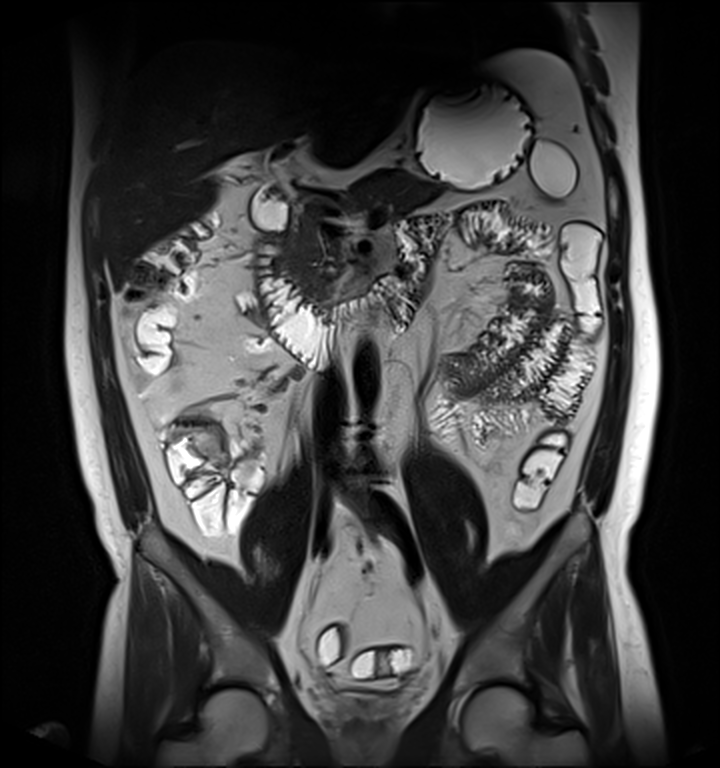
Coronal T2-weighted MRI of the abdomen and pelvis (MR enterography).
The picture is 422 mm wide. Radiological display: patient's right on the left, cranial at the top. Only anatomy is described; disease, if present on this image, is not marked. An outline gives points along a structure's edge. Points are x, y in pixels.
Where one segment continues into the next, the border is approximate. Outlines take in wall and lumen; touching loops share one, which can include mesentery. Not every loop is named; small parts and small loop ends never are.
The stomach is seen at outline 474,72 503,78 525,98 535,116 535,141 527,161 507,181 481,193 460,193 418,167 412,153 412,122 422,100 442,82.
Duodenum: outline 260,188 277,188 287,196 291,225 285,236 285,263 301,293 320,308 355,298 378,276 393,272 398,263 394,224 410,216 423,218 421,245 431,260 431,289 395,343 380,347 376,343 380,332 375,325 359,333 350,331 335,340 331,357 319,369 300,363 276,343 256,319 258,304 248,269 256,232 246,217 246,204.
The small bowel lies in 3 separate regions: outline 160,304 171,306 177,314 173,330 175,361 167,371 152,377 134,359 134,326 144,310; outline 186,414 207,416 221,422 227,428 230,442 243,438 248,442 259,442 263,448 265,483 237,533 224,531 215,537 206,537 190,515 188,502 180,491 188,478 198,472 227,476 232,460 220,449 213,431 191,425 184,427 180,420; outline 492,198 505,200 518,218 551,226 553,253 545,262 545,269 553,282 555,299 573,320 577,337 593,348 595,373 575,417 567,423 554,425 534,419 517,435 492,439 487,445 476,447 469,439 442,439 432,433 424,404 436,381 440,358 473,344 504,301 502,272 508,258 470,249 457,237 450,237 432,261 422,245 424,218 420,214 449,212, minus the area inside outline 466,402 473,402 475,404 475,409 469,415 464,409 464,404.
The cecum occupies outline 180,414 185,414 179,420 184,428 191,426 213,432 219,449 231,463 223,475 207,471 192,473 178,489 168,477 162,448 168,426.
The ascending colon is seen at outline 140,268 171,268 183,272 177,291 168,291 159,305 149,309 146,309 145,301 130,301 128,290 134,285.
The transverse colon lies in 2 separate regions: outline 190,220 215,222 211,226 215,230 215,241 205,242 197,265 185,271 171,267 140,267 136,260 142,254 159,248 162,240 173,236; outline 536,138 553,140 563,150 563,177 559,181 542,181 537,189 526,169.
Descending colon, 3 separate parts: outline 552,426 563,426 573,434 571,449 557,477 549,489 541,485 514,485 520,458 536,436; outline 560,144 577,160 579,183 563,203 552,205 540,195 538,186 542,182 559,182 564,177 564,150; outline 568,220 589,220 605,236 597,270 603,331 593,345 582,341 576,333 568,290 556,265 558,232.
Sigmoid colon, 3 separate parts: outline 330,622 347,624 347,653 331,667 320,667 314,655 314,640; outline 384,644 411,646 417,658 417,671 403,679 354,681 348,675 350,658 362,648; outline 512,486 541,486 547,490 547,495 537,511 518,513 510,503.